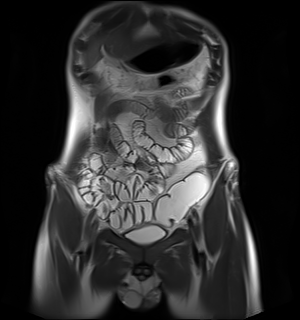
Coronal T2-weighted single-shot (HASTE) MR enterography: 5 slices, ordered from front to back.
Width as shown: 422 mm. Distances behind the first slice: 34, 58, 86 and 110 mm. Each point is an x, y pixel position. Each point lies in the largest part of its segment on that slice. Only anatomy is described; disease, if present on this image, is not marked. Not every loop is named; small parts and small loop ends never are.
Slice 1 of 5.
Stomach (165, 57), small intestine (jejunum and ileum) (189, 144), transverse colon (163, 80), descending colon (200, 180), sigmoid colon (175, 200).
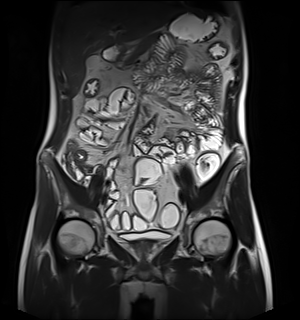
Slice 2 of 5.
Stomach (188, 27), duodenum (157, 66), small intestine (jejunum and ileum) (215, 146), cecum (68, 158), ascending colon (91, 88), transverse colon (218, 50), descending colon (207, 163), sigmoid colon (147, 171).
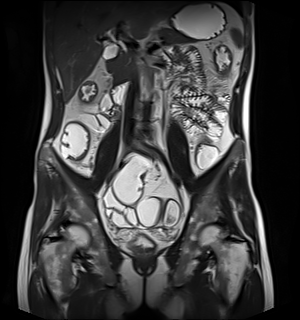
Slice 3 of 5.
Stomach (203, 21), duodenum (118, 93), small intestine (jejunum and ileum) (222, 115), ascending colon (75, 141), descending colon (206, 153), sigmoid colon (128, 188), rectum (143, 245).
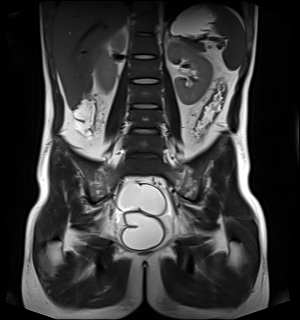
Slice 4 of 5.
Stomach (194, 21), small intestine (jejunum and ileum) (117, 215), ascending colon (85, 113), descending colon (211, 109), sigmoid colon (127, 199), rectum (144, 230).
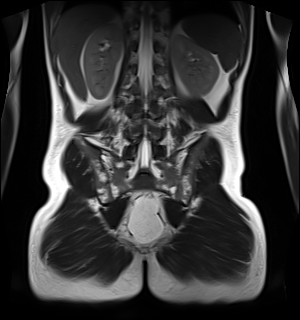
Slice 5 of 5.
Rectum (144, 222).
In order along the tract: stomach on slices 1, 2, 3 and 4; duodenum on slices 2 and 3; small intestine (jejunum and ileum) on slices 1, 2, 3 and 4; cecum on slice 2; ascending colon on slices 2, 3 and 4; transverse colon on slices 1 and 2; descending colon on slices 1, 2, 3 and 4; sigmoid colon on slices 1, 2, 3 and 4; rectum on slices 3, 4 and 5.